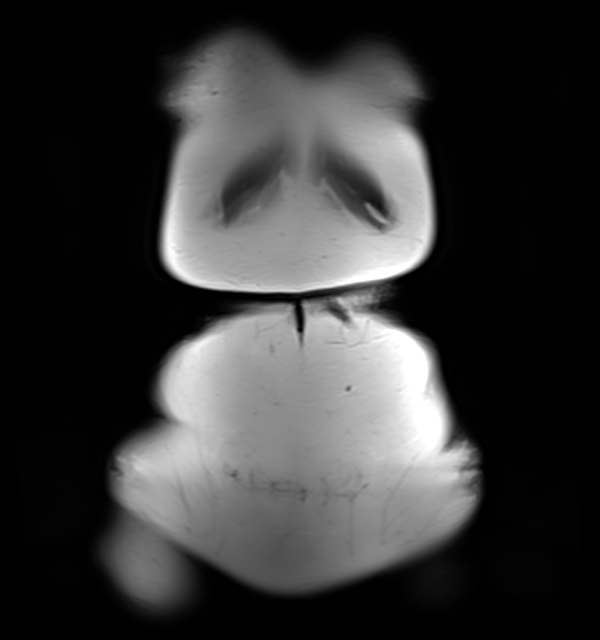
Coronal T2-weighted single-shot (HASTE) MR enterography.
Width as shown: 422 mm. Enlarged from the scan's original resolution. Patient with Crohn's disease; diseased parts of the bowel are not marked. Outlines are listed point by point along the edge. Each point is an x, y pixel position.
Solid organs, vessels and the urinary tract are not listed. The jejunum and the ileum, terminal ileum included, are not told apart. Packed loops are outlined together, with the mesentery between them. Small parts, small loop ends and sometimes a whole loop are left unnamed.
This image shows no part of the stomach, small intestine, colon or rectum.